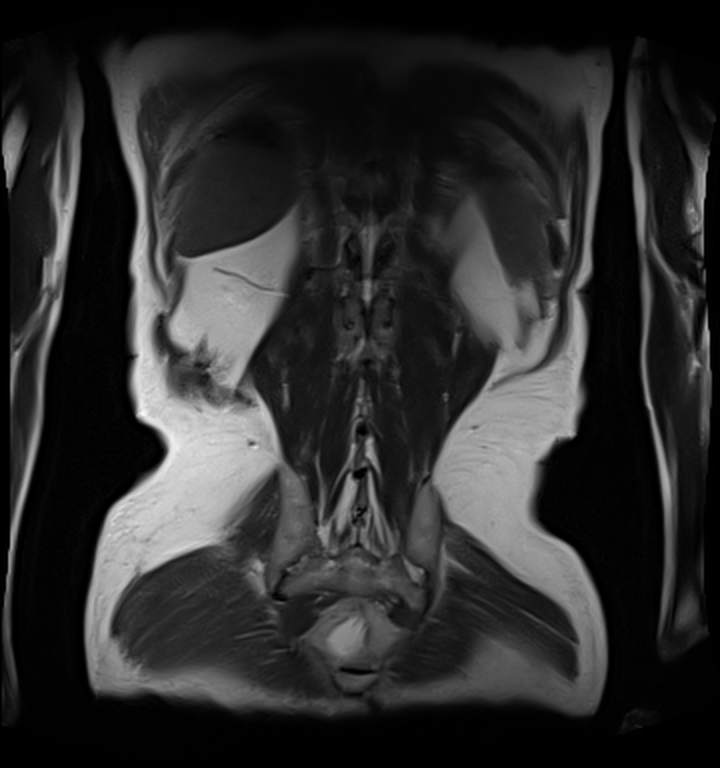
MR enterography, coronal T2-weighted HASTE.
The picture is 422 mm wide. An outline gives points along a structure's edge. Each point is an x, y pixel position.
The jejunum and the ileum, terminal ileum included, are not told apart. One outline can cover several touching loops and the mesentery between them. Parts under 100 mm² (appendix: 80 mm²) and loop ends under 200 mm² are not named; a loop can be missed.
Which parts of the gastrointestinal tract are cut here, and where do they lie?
The slice passes through the rectum.
The rectum lies at outline 350,616 361,616 365,620 367,639 357,655 336,659 326,651 326,636 332,624.